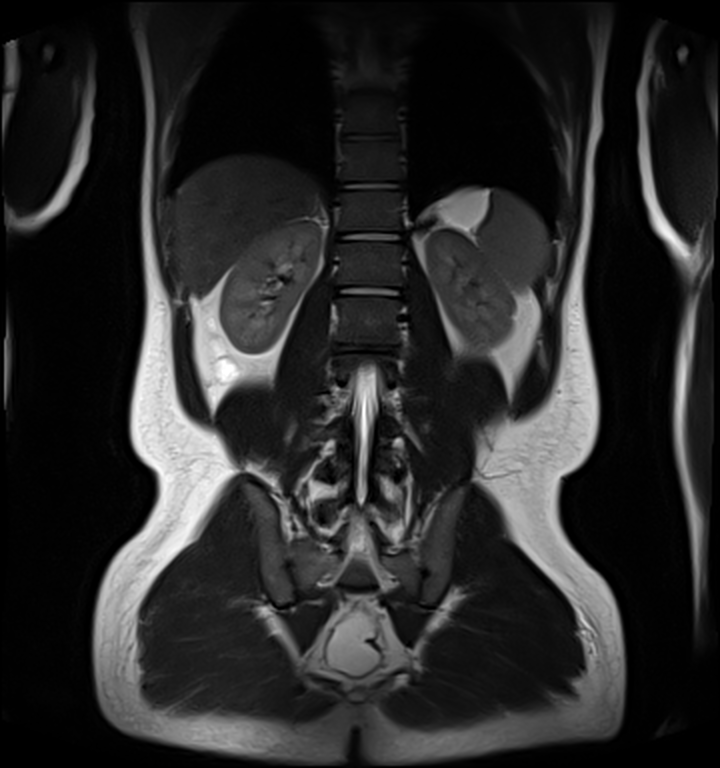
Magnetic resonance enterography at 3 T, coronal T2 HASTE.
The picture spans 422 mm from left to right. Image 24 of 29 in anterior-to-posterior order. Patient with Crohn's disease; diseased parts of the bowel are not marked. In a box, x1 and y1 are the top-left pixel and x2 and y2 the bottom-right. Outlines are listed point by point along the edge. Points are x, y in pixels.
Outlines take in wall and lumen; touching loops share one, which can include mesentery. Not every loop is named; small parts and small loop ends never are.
The slice passes through the stomach on the patient's left, the ascending colon on the patient's right and the rectum.
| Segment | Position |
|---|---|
| stomach | box x1=432 y1=186 x2=491 y2=233 |
| ascending colon | outline 208,318 217,320 215,333 223,338 227,357 237,368 237,375 231,381 222,381 218,377 210,347 214,334 208,331 |
| rectum | box x1=322 y1=606 x2=383 y2=679 |